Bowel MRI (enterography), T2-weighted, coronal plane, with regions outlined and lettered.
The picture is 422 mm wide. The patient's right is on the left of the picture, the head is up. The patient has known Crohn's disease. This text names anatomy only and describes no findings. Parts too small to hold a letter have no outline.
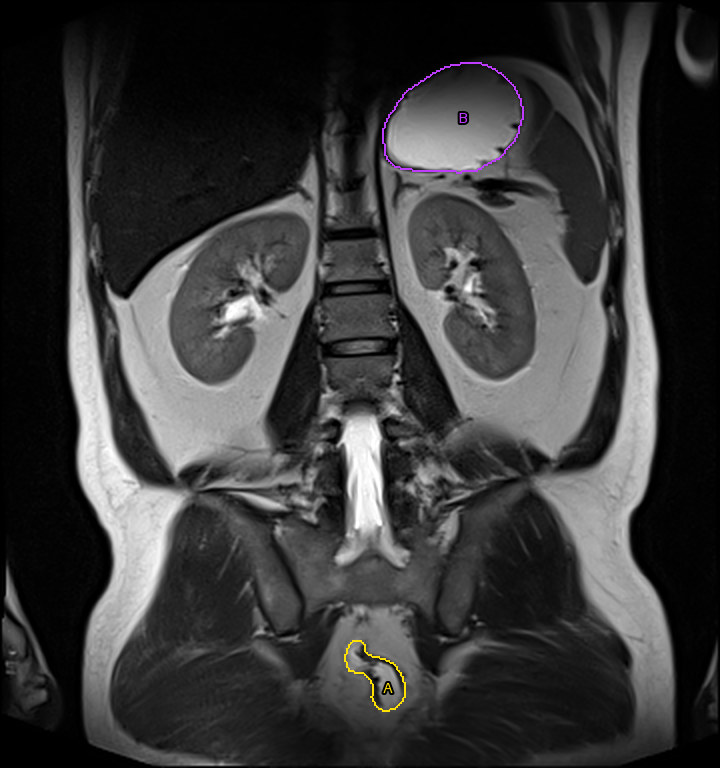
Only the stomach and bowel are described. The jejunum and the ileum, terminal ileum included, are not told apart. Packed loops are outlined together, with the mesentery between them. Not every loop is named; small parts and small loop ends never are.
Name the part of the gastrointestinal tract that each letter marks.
A: rectum
B: stomach